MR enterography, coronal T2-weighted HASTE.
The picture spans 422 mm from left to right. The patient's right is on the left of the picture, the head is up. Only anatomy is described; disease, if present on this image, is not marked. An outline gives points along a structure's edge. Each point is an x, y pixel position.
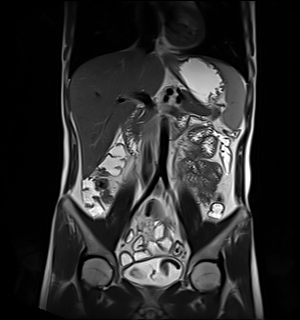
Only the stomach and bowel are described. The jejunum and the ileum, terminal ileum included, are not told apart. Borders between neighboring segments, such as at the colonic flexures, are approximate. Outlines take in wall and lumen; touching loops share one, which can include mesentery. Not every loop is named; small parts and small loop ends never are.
The slice passes through the stomach on the left side, the duodenum on both sides, the small bowel on both sides, the cecum on the right side, the ascending colon on the right side, the transverse colon on the left side, the descending colon on the left side and the sigmoid colon on the left side.
The stomach occupies outline (190, 56) (200, 57) (207, 62) (215, 65) (225, 82) (223, 93) (218, 97) (217, 101) (211, 106) (205, 106) (196, 100) (176, 75) (178, 64).
The duodenum appears in 2 parts: outline (139, 107) (144, 108) (145, 112) (141, 118) (133, 121) (132, 127) (135, 133) (141, 133) (143, 145) (138, 155) (133, 156) (127, 150) (121, 129) (125, 123) (127, 116) (135, 108); outline (185, 114) (188, 114) (188, 123) (185, 127) (185, 131) (176, 139) (171, 140) (171, 123) (175, 123) (177, 119).
The small bowel lies in 4 separate regions: outline (98, 177) (108, 180) (108, 190) (112, 197) (110, 203) (104, 203) (102, 201) (100, 197) (102, 191) (98, 190) (95, 187) (95, 181); outline (151, 200) (158, 201) (162, 207) (164, 216) (170, 218) (175, 223) (171, 246) (165, 254) (134, 260) (127, 265) (122, 265) (119, 258) (120, 253) (122, 251) (127, 251) (130, 254) (132, 254) (132, 244) (139, 235) (143, 237) (145, 242) (155, 239) (153, 236) (153, 222) (155, 220) (145, 214) (146, 206); outline (129, 229) (133, 230) (134, 236) (129, 242) (126, 243) (124, 241) (124, 237); outline (189, 115) (203, 116) (208, 120) (214, 128) (208, 134) (213, 136) (218, 142) (216, 151) (210, 160) (220, 164) (223, 174) (217, 185) (213, 199) (207, 206) (204, 206) (200, 203) (197, 189) (194, 186) (187, 185) (183, 181) (180, 174) (181, 171) (178, 166) (185, 157) (184, 148) (189, 144) (187, 138) (189, 130) (187, 126) (189, 123).
The cecum occupies outline (83, 177) (88, 177) (93, 180) (94, 187) (100, 192) (99, 200) (103, 207) (103, 213) (100, 216) (93, 217) (89, 212) (90, 208) (85, 205) (82, 199) (80, 180).
Ascending colon: outline (119, 131) (122, 133) (122, 138) (124, 140) (124, 146) (126, 149) (125, 166) (118, 175) (102, 175) (98, 176) (95, 180) (92, 179) (89, 176) (115, 142).
Transverse colon: outline (213, 130) (216, 130) (219, 133) (225, 133) (230, 138) (229, 147) (231, 151) (232, 159) (230, 164) (230, 171) (228, 174) (225, 172) (221, 157) (219, 155) (220, 141) (212, 133).
The descending colon lies at outline (224, 129) (230, 133) (234, 130) (240, 130) (241, 131) (235, 138) (232, 138) (223, 131).
The sigmoid colon appears in 2 parts: outline (176, 240) (181, 242) (184, 246) (184, 252) (179, 256) (174, 256) (169, 253) (173, 242); outline (214, 202) (222, 202) (224, 205) (223, 213) (221, 217) (217, 219) (211, 218) (207, 215) (207, 212) (209, 210) (211, 204).